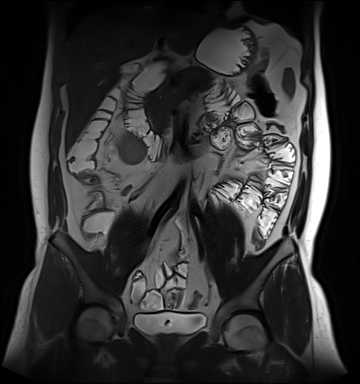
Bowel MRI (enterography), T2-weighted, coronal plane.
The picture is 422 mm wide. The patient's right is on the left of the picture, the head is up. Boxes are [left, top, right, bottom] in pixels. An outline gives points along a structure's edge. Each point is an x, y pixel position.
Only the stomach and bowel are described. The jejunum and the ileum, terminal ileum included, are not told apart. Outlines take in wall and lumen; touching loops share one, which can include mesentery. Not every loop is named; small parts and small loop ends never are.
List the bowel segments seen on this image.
This slice shows the stomach on the patient's left, the duodenum on both sides of the midline, the jejunum/ileum on both sides of the midline, the cecum on the patient's right, the ascending colon on the patient's right, the descending colon on the patient's left and the sigmoid colon.
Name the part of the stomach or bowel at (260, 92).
Descending colon.
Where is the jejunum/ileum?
Outline 179,214 184,215 183,226 187,234 187,238 185,239 188,249 188,273 184,308 159,312 141,310 130,301 129,294 133,274 137,270 140,270 146,278 147,287 154,287 156,270 164,261 171,259 171,256 179,246 181,238 184,237 182,231 175,223 175,219; outline 220,82 233,87 243,99 252,105 256,114 254,121 264,133 276,132 286,136 296,151 293,178 286,204 266,239 261,236 256,228 258,210 249,213 231,202 214,205 206,196 209,189 226,177 245,180 252,172 258,172 264,176 267,168 261,161 263,155 260,153 251,151 239,157 235,154 234,144 224,150 218,150 210,144 211,136 228,120 230,111 222,88 223,84.
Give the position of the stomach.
Box [194, 26, 257, 76].
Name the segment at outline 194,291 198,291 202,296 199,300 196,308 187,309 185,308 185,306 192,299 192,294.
Sigmoid colon.